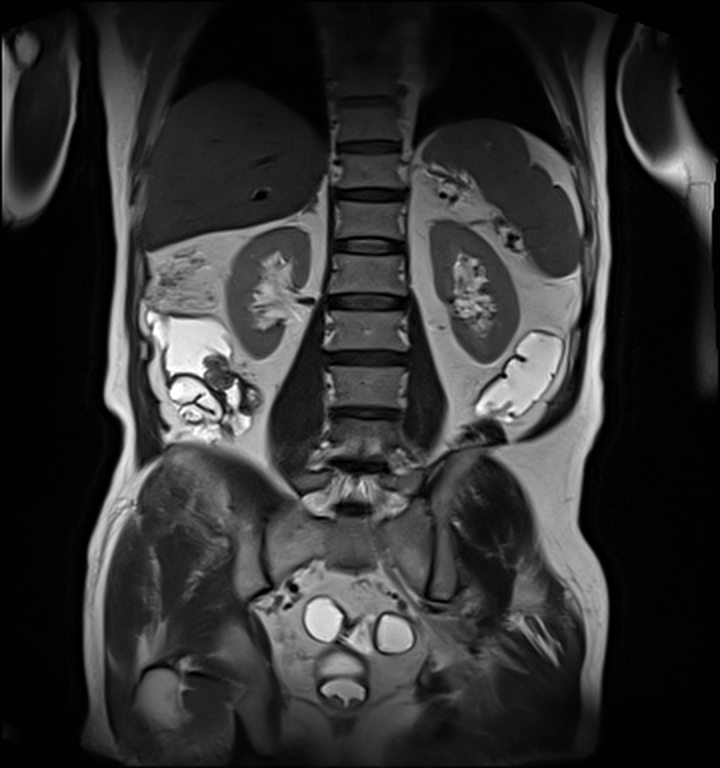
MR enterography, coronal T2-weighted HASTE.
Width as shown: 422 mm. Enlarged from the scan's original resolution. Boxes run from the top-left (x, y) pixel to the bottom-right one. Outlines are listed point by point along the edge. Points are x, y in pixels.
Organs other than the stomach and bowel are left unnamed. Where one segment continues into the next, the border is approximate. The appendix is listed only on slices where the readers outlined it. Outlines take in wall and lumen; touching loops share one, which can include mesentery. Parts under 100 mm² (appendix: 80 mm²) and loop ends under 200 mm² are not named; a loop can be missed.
The slice passes through the stomach on the patient's left, the jejunum/ileum on the patient's right, the cecum on the patient's right, the ascending colon on the patient's right, the descending colon on the patient's left, the sigmoid colon and the rectum.
The stomach occupies box (424, 162) to (469, 197).
The jejunum/ileum lies in 2 separate regions: box (168, 374) to (223, 427); outline 216,354 227,360 227,367 233,374 233,381 227,387 218,387 208,377 210,370 206,367 206,358.
The cecum lies at outline 174,348 189,348 204,358 219,352 205,358 205,367 209,370 207,377 218,388 227,388 234,381 231,370 263,392 263,403 255,408 253,425 247,431 234,437 222,425 224,404 193,373 174,375 169,383 166,381 160,352.
Ascending colon: box (142, 308) to (231, 361).
Descending colon: outline 538,326 563,330 565,355 553,387 525,417 509,421 498,421 493,415 476,417 470,408 478,390 494,372 500,371 522,334.
The sigmoid colon occupies box (302, 594) to (415, 657).
The rectum occupies box (314, 640) to (369, 707).